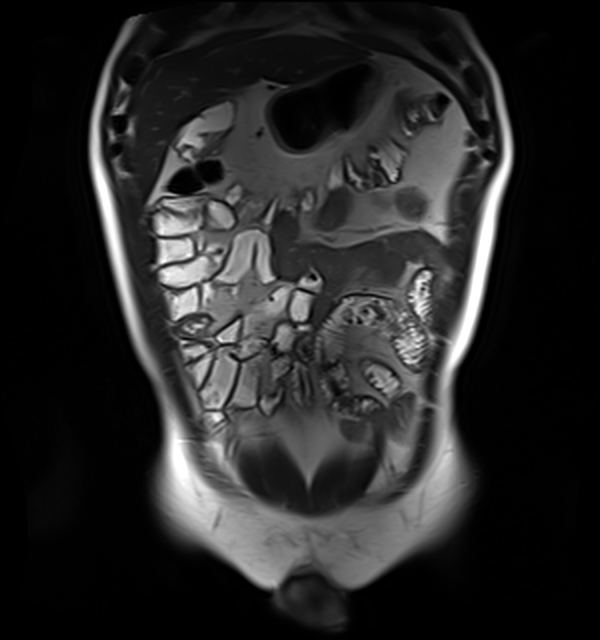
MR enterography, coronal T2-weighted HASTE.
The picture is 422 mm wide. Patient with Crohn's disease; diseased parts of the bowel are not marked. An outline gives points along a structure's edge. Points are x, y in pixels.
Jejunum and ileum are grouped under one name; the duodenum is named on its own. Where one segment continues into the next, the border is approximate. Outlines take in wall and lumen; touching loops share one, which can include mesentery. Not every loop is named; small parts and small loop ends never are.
The stomach lies at outline 358,64 375,64 381,70 379,97 361,123 345,133 332,135 307,153 284,151 266,123 264,110 268,100 282,90 309,86 338,70.
Small intestine, 3 separate parts: outline 202,192 221,194 241,214 242,228 261,226 268,236 276,214 293,214 297,231 292,244 317,240 332,250 341,250 388,232 429,232 447,250 447,259 439,268 433,284 435,303 427,326 431,341 425,367 419,373 400,363 390,343 390,332 385,329 354,325 343,336 343,359 351,376 351,389 356,394 371,394 379,398 380,394 364,381 358,364 362,358 375,358 389,364 399,374 403,391 413,394 411,403 401,415 394,417 386,413 368,423 363,435 352,441 342,435 338,422 328,415 326,402 316,391 307,407 292,403 288,397 271,417 252,413 238,419 233,424 235,433 231,441 222,441 206,429 196,390 182,369 178,346 166,317 162,286 154,275 156,250 154,232 150,227 152,206 158,198 168,194 195,196, excluding the area inside outline 408,262 417,262 421,265 411,274 409,283 405,288 405,305 407,307 398,305 398,302 389,295 366,293 365,291 344,293 337,298 337,301 334,301 334,296 348,279 350,266 365,268 353,278 353,283 356,286 364,284 366,286 395,286 402,279, outline 248,272 253,272 257,281 264,286 281,283 270,289 263,299 254,303 247,313 236,313 227,323 210,333 214,318 207,311 202,311 202,308 216,297 218,290 237,296 240,282, outline 270,320 275,320 271,326 271,331 267,335 258,333 258,328 and outline 312,366 315,366 315,369 317,370 315,381 312,379; outline 336,186 347,186 351,190 351,215 335,229 320,227 314,231 310,227 312,214 326,203 328,194; outline 404,186 417,188 425,196 425,217 408,219 398,207 398,194.
The ascending colon occupies outline 198,162 219,162 221,179 215,185 204,183 195,195 170,193 170,174 184,166 195,166.
The transverse colon lies in 3 separate regions: outline 218,100 233,102 239,108 229,122 229,137 221,146 219,155 210,155 197,163 182,161 178,152 172,149 178,133 176,128; outline 232,180 241,182 258,202 267,202 272,198 289,200 295,198 304,188 315,188 319,199 309,213 298,215 293,211 280,211 264,227 257,221 244,219 236,211 234,204 222,197 220,192; outline 400,90 413,90 422,98 443,92 449,98 449,105 439,123 422,127 413,137 404,137 399,125 391,130 391,137 407,150 401,179 393,185 365,191 356,191 347,185 324,187 328,172 339,166 344,158 349,158 360,168 366,163 368,148 382,137.